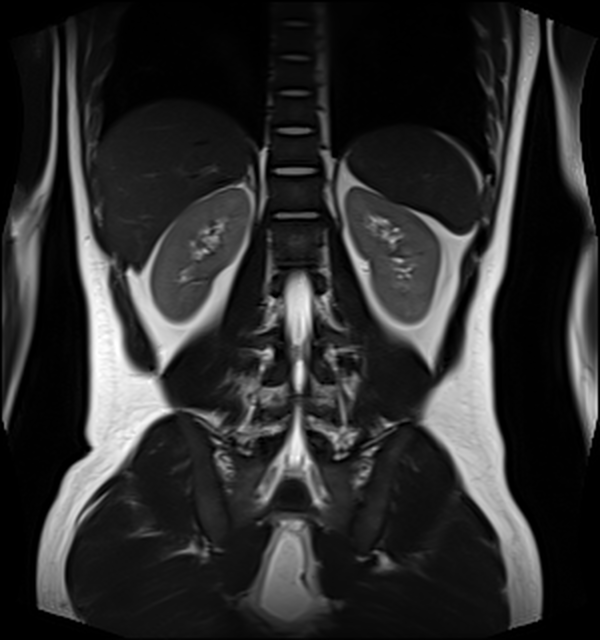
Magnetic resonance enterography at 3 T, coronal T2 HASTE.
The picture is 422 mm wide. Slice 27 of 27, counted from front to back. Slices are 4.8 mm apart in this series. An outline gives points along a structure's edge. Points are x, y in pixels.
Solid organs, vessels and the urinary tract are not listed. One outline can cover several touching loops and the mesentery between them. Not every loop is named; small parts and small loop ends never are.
The slice passes through the rectum.
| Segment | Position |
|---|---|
| rectum | outline (284, 530) (299, 534) (305, 542) (305, 579) (313, 594) (311, 609) (293, 623) (278, 621) (258, 607) (258, 588) (266, 558) (278, 534) |